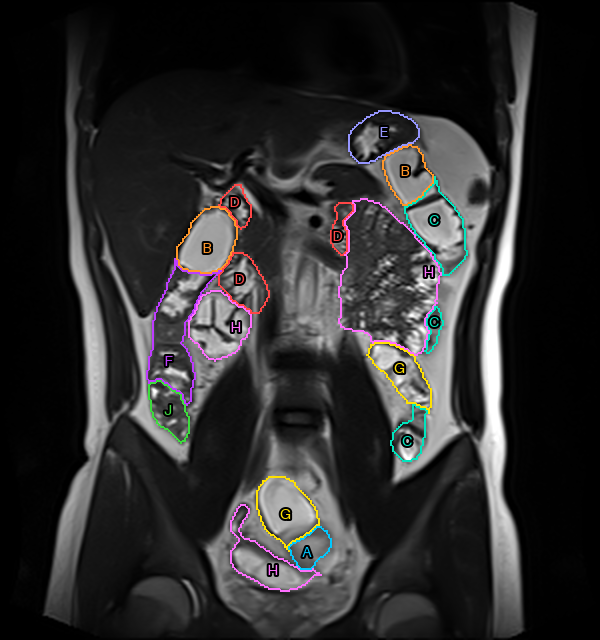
Coronal T2-weighted MRI of the abdomen and pelvis (MR enterography), with regions outlined and lettered.
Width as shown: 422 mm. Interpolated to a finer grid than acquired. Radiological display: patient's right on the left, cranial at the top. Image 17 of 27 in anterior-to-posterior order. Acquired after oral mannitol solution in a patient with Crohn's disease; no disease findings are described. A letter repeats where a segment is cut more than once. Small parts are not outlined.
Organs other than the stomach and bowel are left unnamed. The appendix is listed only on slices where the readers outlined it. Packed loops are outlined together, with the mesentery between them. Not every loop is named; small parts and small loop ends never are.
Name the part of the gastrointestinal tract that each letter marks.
A: rectum
B: transverse colon
C: descending colon
D: duodenum
E: stomach
F: ascending colon
G: sigmoid colon
H: small intestine (jejunum and ileum)
J: cecum